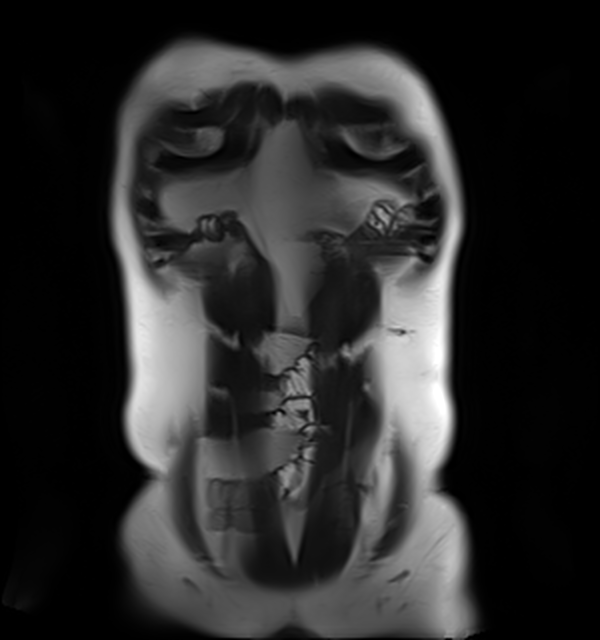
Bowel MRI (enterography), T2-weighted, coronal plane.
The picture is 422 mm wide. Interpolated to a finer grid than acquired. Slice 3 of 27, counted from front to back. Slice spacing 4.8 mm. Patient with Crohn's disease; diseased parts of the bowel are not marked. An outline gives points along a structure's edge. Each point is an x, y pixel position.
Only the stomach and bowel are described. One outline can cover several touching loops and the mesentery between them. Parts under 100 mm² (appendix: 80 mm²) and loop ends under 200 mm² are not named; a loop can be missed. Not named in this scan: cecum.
This slice shows the small intestine on both sides of the midline.
Bowel segments:
- Small intestine: outline 230,210 237,214 235,221 241,226 241,235 237,239 226,231 225,239 221,243 198,239 191,245 186,245 182,241 190,230 198,227 198,220 202,216 223,214; outline 214,478 235,480 249,486 249,503 239,511 230,511 229,517 249,512 251,523 255,526 253,533 246,533 239,527 220,529 210,523 214,517 214,506 208,499 208,484; outline 314,300 323,308 323,331 317,341 329,356 327,365 313,384 313,407 319,428 313,440 315,469 301,501 288,503 271,489 264,489 264,482 278,466 290,459 292,452 298,451 304,438 299,433 272,429 265,425 244,429 242,420 248,412 265,414 280,405 282,396 277,391 264,389 261,385 256,385 254,380 258,377 258,372 279,374 284,368 291,366 304,353 308,344 314,341 311,337 294,335 282,329 294,322 305,322 308,308; outline 262,274 269,278 271,284 277,329 264,331 257,339 252,339 248,333 248,324 258,305 258,286; outline 376,200 393,200 400,208 407,210 409,237 403,249 392,249 380,239 360,245 343,261 332,263 324,259 320,244 306,237 314,230 329,230 351,236 366,221 366,216